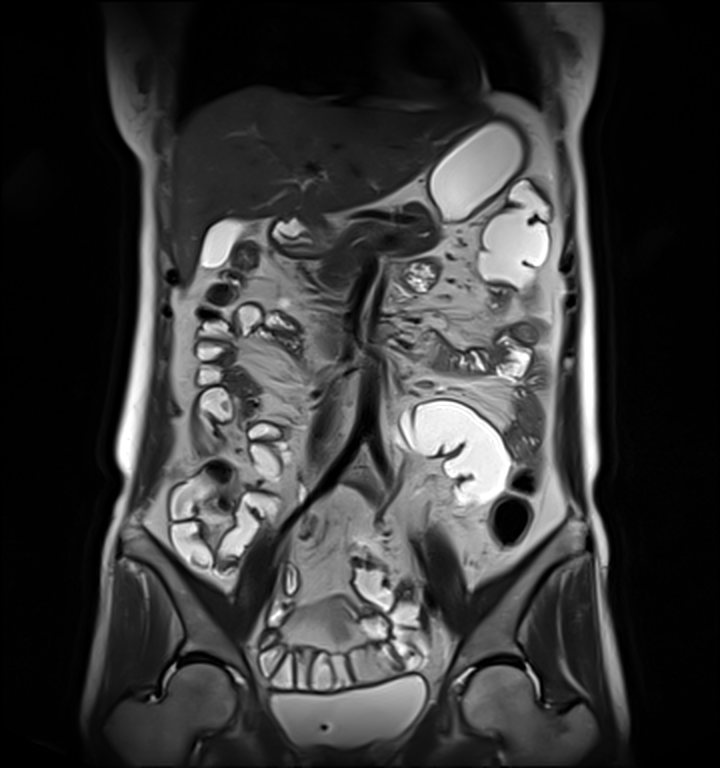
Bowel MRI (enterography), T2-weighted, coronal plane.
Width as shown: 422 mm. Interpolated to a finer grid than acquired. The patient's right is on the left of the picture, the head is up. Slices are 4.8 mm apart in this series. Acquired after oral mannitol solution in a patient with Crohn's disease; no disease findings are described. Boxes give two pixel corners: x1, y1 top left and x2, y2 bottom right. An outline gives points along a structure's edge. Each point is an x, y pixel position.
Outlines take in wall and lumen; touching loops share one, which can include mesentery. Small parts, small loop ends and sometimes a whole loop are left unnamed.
The slice passes through the stomach on both sides of the midline, the small intestine (jejunum and ileum) on both sides of the midline, the cecum to the right of the midline, the ascending colon to the right of the midline, the transverse colon on both sides of the midline, the descending colon to the left of the midline and the sigmoid colon.
{"stomach": "box x1=268 y1=212 x2=315 y2=257; box x1=426 y1=116 x2=529 y2=223", "small intestine (jejunum and ileum)": "outline 250,300 266,310 287,300 287,313 303,328 303,355 294,359 275,343 257,335 240,337 235,342 237,363 263,390 255,417 289,428 289,459 279,479 269,486 281,498 277,519 261,526 239,560 237,577 220,579 205,569 188,565 174,551 168,539 166,498 174,484 191,476 208,459 194,451 190,435 192,402 198,393 194,385 198,360 192,351 196,326 200,322 217,326 224,319 222,314 229,316 238,304, not counting the area inside outline 232,422 245,436 245,451 257,479 241,486 241,503 237,511 229,514 229,527 212,545 208,539 210,526 202,519 202,510 212,501 212,490 206,483 206,464 218,453 220,442 226,439 222,428; outline 286,564 293,564 301,576 293,611 281,626 281,639 288,646 345,652 363,642 364,636 350,616 332,607 328,600 341,594 364,610 373,608 380,614 389,614 398,601 398,584 407,580 415,588 431,638 427,665 383,683 337,693 280,691 272,687 258,669 256,642 264,629 270,602 282,595; box x1=410 y1=260 x2=437 y2=293; outline 526,318 539,318 547,324 547,333 535,351 547,364 549,383 539,392 545,412 539,457 518,463 500,435 514,415 514,388 495,375 464,377 434,369 430,363 430,336 439,334 458,350 487,348 502,328", "cecum": "box x1=206 y1=458 x2=241 y2=513", "ascending colon": "outline 222,270 233,270 245,276 245,283 233,303 213,308 221,312 221,323 202,323 194,317 192,310 198,304 214,307 206,301 204,292 220,279", "transverse colon": "box x1=230 y1=240 x2=261 y2=275; box x1=474 y1=176 x2=553 y2=295", "descending colon": "box x1=488 y1=496 x2=533 y2=529; box x1=508 y1=466 x2=541 y2=499", "sigmoid colon": "box x1=350 y1=546 x2=397 y2=613; outline 434,398 463,402 476,414 485,416 509,450 511,477 505,493 527,501 508,495 493,505 458,507 452,499 452,480 442,469 442,458 426,459 400,447 398,416 414,404; box x1=488 y1=530 x2=527 y2=551"}